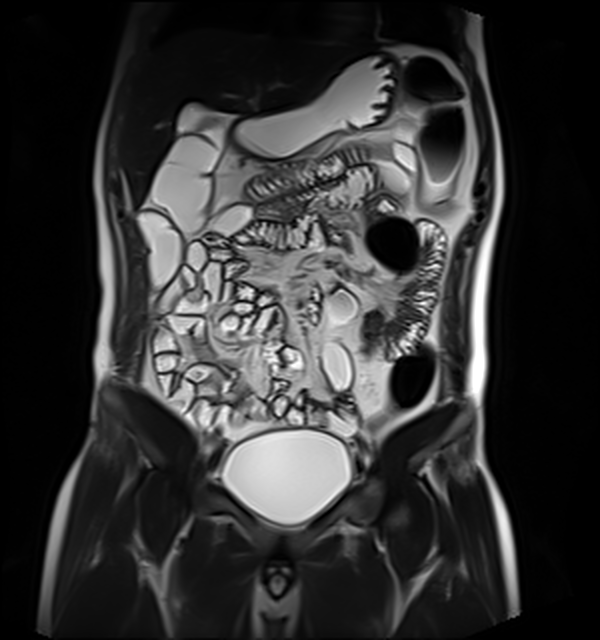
Bowel MRI (enterography), T2-weighted, coronal plane.
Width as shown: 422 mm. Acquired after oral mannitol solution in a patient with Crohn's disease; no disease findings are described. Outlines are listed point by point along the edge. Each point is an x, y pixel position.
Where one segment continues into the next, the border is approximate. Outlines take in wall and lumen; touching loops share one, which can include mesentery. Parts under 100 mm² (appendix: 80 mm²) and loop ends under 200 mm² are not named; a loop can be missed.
The slice passes through the stomach on both sides of the midline, the small bowel on both sides of the midline, the cecum to the right of the midline, the ascending colon to the right of the midline, the transverse colon on both sides of the midline, the descending colon to the left of the midline and the sigmoid colon to the left of the midline.
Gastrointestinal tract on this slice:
- Stomach: outline 376,48 389,50 397,58 401,74 395,107 383,123 359,135 328,135 321,143 298,151 285,161 246,161 234,151 230,137 232,120 301,106 319,96 360,54
- Small bowel: outline 350,142 365,144 375,185 382,194 401,198 403,205 397,211 378,211 365,225 360,219 359,205 353,211 340,211 334,215 329,221 341,224 351,234 355,242 353,253 331,239 326,239 319,251 311,245 295,251 270,249 261,243 240,247 235,251 245,254 251,263 233,283 252,288 273,288 277,292 275,301 283,310 283,335 307,356 307,363 301,368 297,381 283,388 287,399 304,388 311,392 309,397 318,402 333,402 338,394 349,394 361,412 357,439 342,439 329,431 318,431 305,425 246,435 237,441 224,439 217,427 205,433 196,429 158,391 146,347 148,332 158,323 152,317 152,302 156,294 161,294 170,285 182,264 188,265 184,250 190,242 204,232 235,238 248,225 254,212 245,201 236,201 236,194 240,184 248,178 266,175 268,166 264,164 302,160 319,162 325,160 326,154 334,148, not counting the area inside outline 192,288 197,288 199,290 199,295 195,299 191,295 188,295 188,292, outline 208,310 213,316 213,323 218,328 223,328 236,344 249,344 252,348 259,346 263,350 263,369 271,374 271,379 261,395 256,395 250,389 239,367 216,353 213,343 207,351 200,349 and outline 184,334 193,342 195,361 183,373 178,373 174,366 184,357 180,345 180,338; outline 314,280 319,280 321,290 321,313 315,329 306,323 298,311 298,304 306,297; outline 332,252 345,254 352,264 366,270 373,262 385,273 372,267 363,280 363,289 356,287 340,279 326,265 326,256; outline 416,218 437,224 447,240 445,259 435,278 436,284 441,282 437,294 437,311 425,339 411,353 399,359 386,359 384,342 392,324 378,310 387,314 396,305 400,295 400,282 405,282 422,263 424,252 420,245 420,234 410,221
- Cecum: outline 158,252 179,254 183,263 169,285 161,293 154,295 146,281 146,256
- Ascending colon: outline 192,130 205,132 214,146 219,144 225,150 225,157 215,172 215,203 209,223 197,239 185,246 183,257 165,251 146,255 132,216 144,205 142,200 150,189 154,172 164,161 172,138
- Transverse colon: outline 212,120 223,122 229,132 229,143 225,149 219,143 214,145 212,138 196,127; outline 220,198 225,198 230,204 245,202 253,212 253,217 235,237 222,237 215,231 206,231 212,208; outline 416,54 435,56 446,70 455,74 467,95 461,101 426,105 419,112 421,125 415,134 415,179 411,193 407,199 402,199 382,193 370,160 390,155 388,130 396,118 406,113 402,72 408,60
- Descending colon: outline 452,102 459,102 467,110 467,149 451,196 453,207 445,213 426,213 416,199 416,134 428,106
- Sigmoid colon: outline 342,340 351,354 353,387 347,393 334,395 324,387 324,380 320,377 318,354 326,342; outline 336,282 343,282 353,288 361,303 353,323 350,321 347,325 330,327 326,323 322,296; outline 368,308 370,312 374,308 379,312 387,322 387,329 379,347 373,351 362,351 358,349 360,338 356,328; outline 378,212 403,212 415,218 409,221 419,234 423,257 405,281 388,275 364,247 364,228; outline 420,344 431,346 437,356 431,389 413,411 407,415 392,415 384,403 390,370